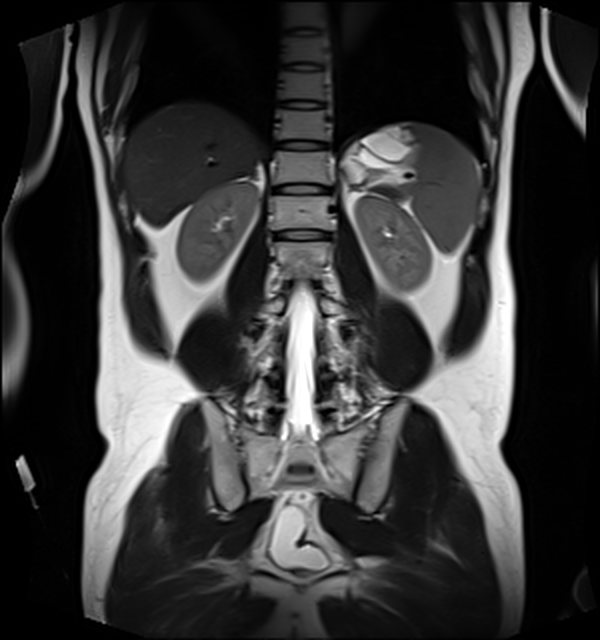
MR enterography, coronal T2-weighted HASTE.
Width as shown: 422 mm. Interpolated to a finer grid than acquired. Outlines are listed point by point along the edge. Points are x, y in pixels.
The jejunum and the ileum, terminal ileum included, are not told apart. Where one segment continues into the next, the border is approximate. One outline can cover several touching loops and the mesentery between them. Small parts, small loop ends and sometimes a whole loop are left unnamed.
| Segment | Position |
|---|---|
| stomach | outline (386, 124) (403, 124) (411, 128) (415, 136) (413, 151) (403, 161) (383, 167) (366, 167) (358, 163) (354, 159) (358, 140) |
| rectum | outline (286, 502) (307, 510) (307, 537) (317, 542) (331, 558) (331, 565) (325, 571) (296, 577) (274, 567) (266, 557) (270, 526) (276, 512) |